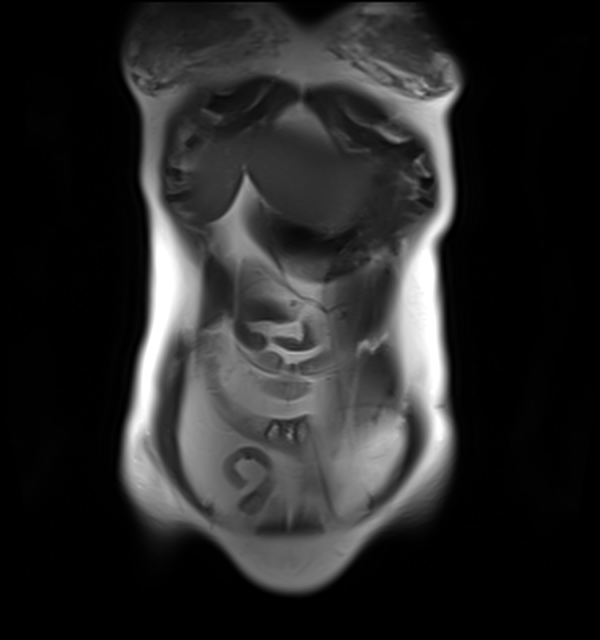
Magnetic resonance enterography at 3 T, coronal T2 HASTE.
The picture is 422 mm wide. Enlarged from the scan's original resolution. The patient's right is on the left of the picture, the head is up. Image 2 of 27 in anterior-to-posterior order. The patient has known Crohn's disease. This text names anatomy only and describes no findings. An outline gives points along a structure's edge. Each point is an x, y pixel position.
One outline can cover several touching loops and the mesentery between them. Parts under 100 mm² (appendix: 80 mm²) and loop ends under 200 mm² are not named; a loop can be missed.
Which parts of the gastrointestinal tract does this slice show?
Seen on this image: the stomach, the small bowel and the transverse colon.
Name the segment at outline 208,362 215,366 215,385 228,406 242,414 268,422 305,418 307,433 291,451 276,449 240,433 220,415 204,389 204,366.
Transverse colon.
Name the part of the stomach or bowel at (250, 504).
Small bowel.
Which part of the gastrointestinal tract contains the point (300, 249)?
Stomach.